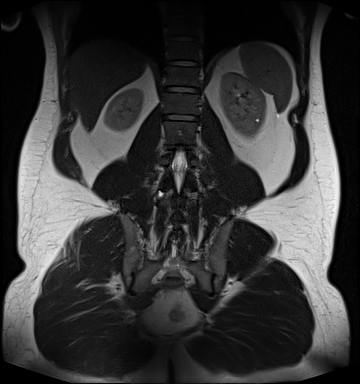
Bowel MRI (enterography), T2-weighted, coronal plane.
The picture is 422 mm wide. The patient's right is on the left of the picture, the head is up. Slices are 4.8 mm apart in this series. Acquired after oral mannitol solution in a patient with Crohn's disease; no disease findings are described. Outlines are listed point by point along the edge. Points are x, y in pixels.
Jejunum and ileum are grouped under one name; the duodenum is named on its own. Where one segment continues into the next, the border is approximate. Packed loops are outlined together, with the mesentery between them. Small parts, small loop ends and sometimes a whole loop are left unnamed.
{"rectum": "outline 176,305 180,305 184,314 184,317 180,321 172,321 169,318 170,311"}